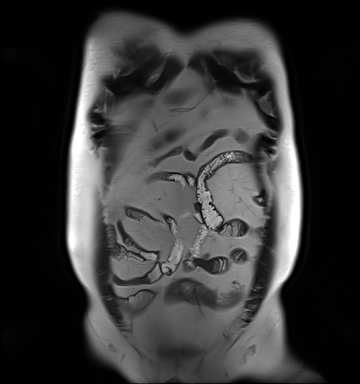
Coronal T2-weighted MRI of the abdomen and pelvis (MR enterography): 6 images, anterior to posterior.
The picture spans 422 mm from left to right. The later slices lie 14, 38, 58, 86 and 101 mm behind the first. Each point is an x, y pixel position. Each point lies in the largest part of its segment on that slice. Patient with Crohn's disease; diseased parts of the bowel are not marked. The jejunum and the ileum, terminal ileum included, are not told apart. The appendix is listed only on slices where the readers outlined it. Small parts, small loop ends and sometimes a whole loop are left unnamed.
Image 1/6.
Small intestine (209, 218), transverse colon (171, 136), sigmoid colon (188, 290).
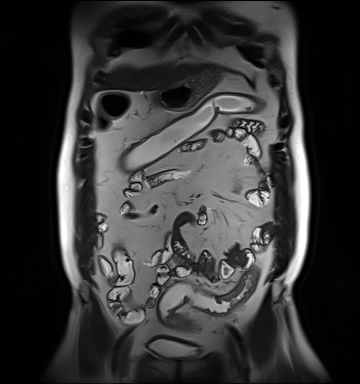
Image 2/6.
Stomach (181, 96), small intestine (256, 232), transverse colon (157, 145), sigmoid colon (175, 297).
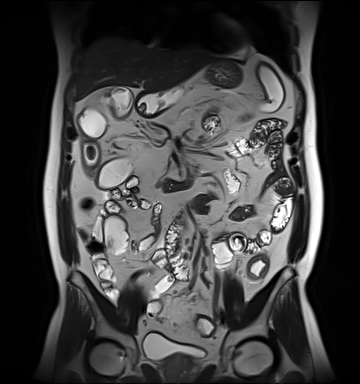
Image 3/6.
Stomach (149, 104), duodenum (168, 185), small intestine (164, 281), cecum (94, 247), ascending colon (121, 101), transverse colon (93, 124), sigmoid colon (257, 268).
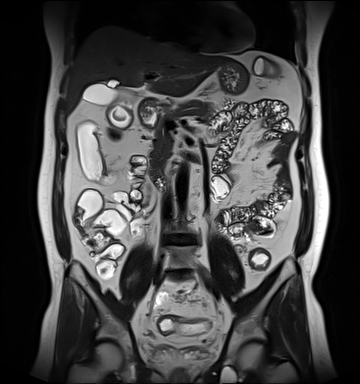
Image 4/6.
Stomach (234, 78), duodenum (149, 121), small intestine (219, 193), cecum (95, 238), ascending colon (90, 202), transverse colon (92, 164), descending colon (275, 72), sigmoid colon (169, 324), rectum (179, 375).
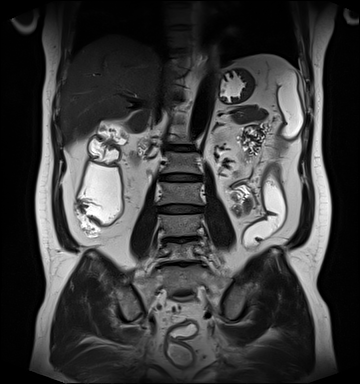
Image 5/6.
Stomach (236, 85), duodenum (142, 144), small intestine (252, 143), ascending colon (100, 202), descending colon (273, 198), rectum (181, 355).
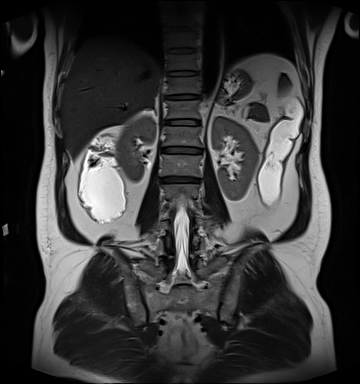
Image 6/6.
Stomach (236, 85), ascending colon (101, 190), descending colon (282, 137), rectum (177, 342).
Summary: stomach on images 2, 3, 4, 5 and 6; duodenum on images 3, 4 and 5; small intestine on images 1, 2, 3, 4 and 5; cecum on images 3 and 4; ascending colon on images 3, 4, 5 and 6; transverse colon on images 1, 2, 3 and 4; descending colon on images 4, 5 and 6; sigmoid colon on images 1, 2, 3 and 4; rectum on images 4, 5 and 6.